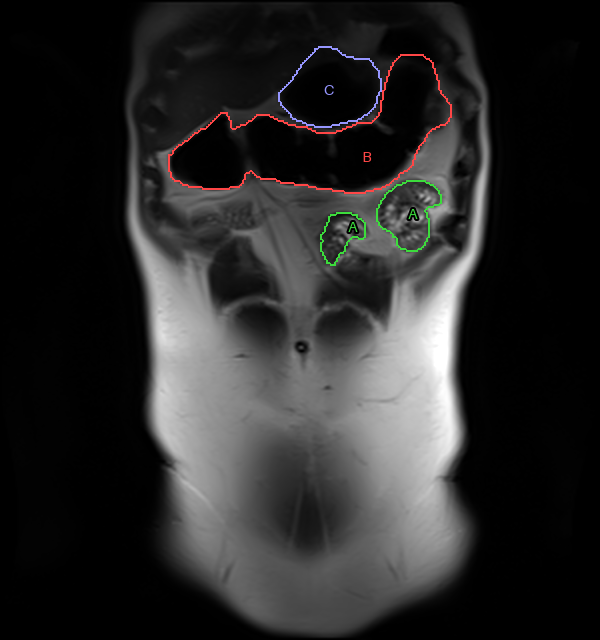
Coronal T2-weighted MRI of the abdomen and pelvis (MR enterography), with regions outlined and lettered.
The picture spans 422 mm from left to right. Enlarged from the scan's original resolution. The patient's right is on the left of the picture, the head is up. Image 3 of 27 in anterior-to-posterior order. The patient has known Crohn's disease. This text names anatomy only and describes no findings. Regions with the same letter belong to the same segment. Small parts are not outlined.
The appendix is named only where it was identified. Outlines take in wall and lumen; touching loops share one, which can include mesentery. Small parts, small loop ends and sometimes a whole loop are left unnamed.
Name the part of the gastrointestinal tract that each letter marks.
A: small bowel
B: transverse colon
C: stomach